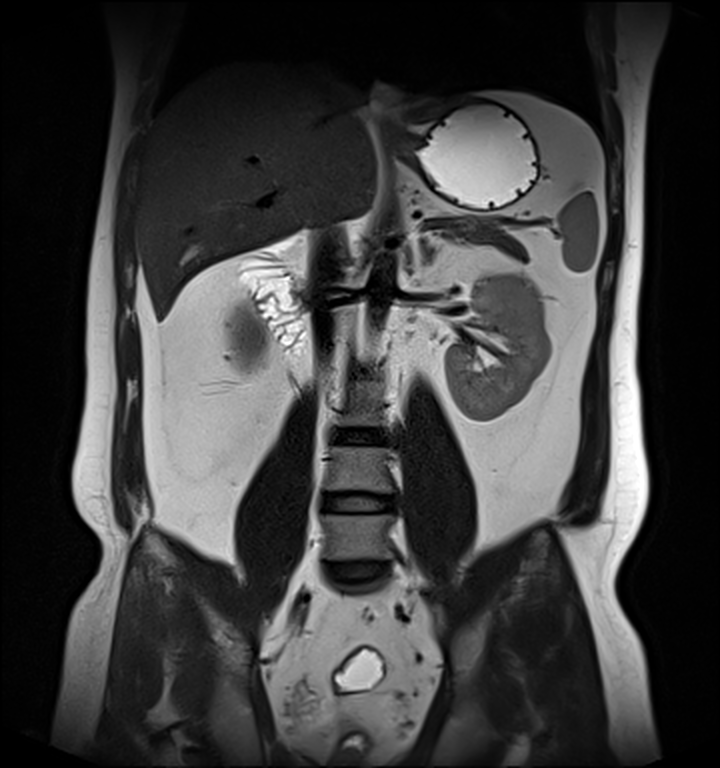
Bowel MRI (enterography), T2-weighted, coronal plane.
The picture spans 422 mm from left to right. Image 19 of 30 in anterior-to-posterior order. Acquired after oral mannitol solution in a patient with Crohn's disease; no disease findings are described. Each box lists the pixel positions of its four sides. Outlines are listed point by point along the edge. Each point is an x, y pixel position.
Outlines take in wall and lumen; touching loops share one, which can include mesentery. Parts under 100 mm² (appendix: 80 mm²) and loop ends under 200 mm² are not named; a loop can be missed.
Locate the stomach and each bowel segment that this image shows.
This slice shows the stomach on the patient's left, the duodenum on the patient's right, the sigmoid colon and the rectum.
The stomach lies at box left=408, top=98, right=541, bottom=211.
The duodenum occupies outline (284, 238) (295, 238) (295, 245) (281, 263) (291, 274) (291, 287) (301, 304) (307, 328) (305, 347) (297, 357) (288, 357) (278, 347) (238, 281) (240, 264) (248, 256).
The sigmoid colon is seen at box left=330, top=644, right=387, bottom=695.
The rectum occupies box left=328, top=720, right=373, bottom=767.